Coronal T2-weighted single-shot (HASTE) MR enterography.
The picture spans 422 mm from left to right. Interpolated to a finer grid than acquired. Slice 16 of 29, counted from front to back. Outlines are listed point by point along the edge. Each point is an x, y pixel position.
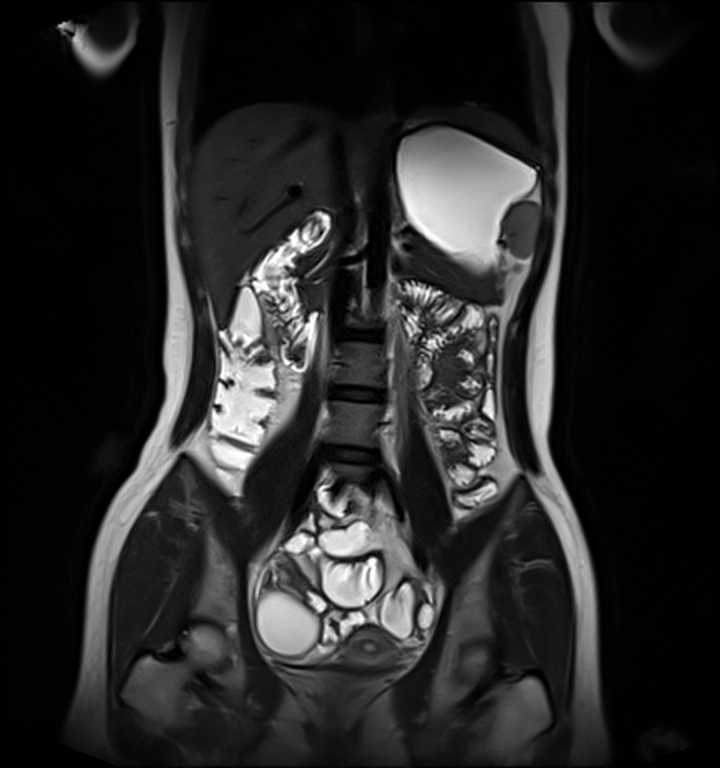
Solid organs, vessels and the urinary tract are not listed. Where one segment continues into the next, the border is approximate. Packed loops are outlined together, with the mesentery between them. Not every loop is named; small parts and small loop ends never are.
The slice passes through the stomach to the left of the midline, the duodenum on both sides of the midline, the small intestine on both sides of the midline, the ascending colon to the right of the midline, the transverse colon on both sides of the midline and the sigmoid colon.
The stomach occupies outline 422,126 469,130 513,152 539,172 533,193 512,203 505,214 499,234 505,257 487,277 468,273 459,263 424,245 400,213 396,148 402,136.
The duodenum lies in 2 separate regions: outline 316,208 325,208 333,216 329,239 309,255 300,255 291,270 291,279 301,290 305,317 310,310 319,310 313,365 309,371 300,371 280,365 276,357 278,336 262,296 256,295 250,285 250,274 260,256; outline 400,278 419,278 443,290 443,295 427,309 402,307 402,296 394,291 394,280.
The small intestine appears in 3 parts: outline 274,554 283,554 286,558 293,556 315,591 332,606 365,610 365,625 350,633 335,649 318,651 316,638 320,637 320,618 306,605 306,594 290,587 290,574 283,565 277,568 277,587 272,587 268,560; outline 326,464 333,464 337,470 334,492 353,484 347,511 359,512 369,524 369,545 351,557 322,553 312,561 303,553 286,553 282,540 308,510 315,510 316,516 320,513 314,480; outline 444,294 451,294 464,306 471,302 483,310 485,349 471,369 484,384 493,380 497,394 497,459 477,472 471,487 454,487 444,475 444,464 465,460 466,450 463,445 450,449 440,443 436,426 455,428 460,422 434,419 420,409 418,390 410,381 410,366 422,342 408,339 404,329 406,316 400,313 402,308 409,308 412,314 419,310 421,323 428,330 449,326 455,317 436,323 436,318 428,315 430,306, excluding the area inside outline 462,334 471,342 471,349 462,345 453,352 453,357 465,362 467,367 463,377 455,382 457,391 452,391 445,383 436,383 434,360.
The ascending colon lies at outline 216,330 223,330 234,344 246,350 265,342 277,366 279,401 269,410 257,459 243,471 216,467 208,457 206,422 218,373.
Transverse colon, 2 separate parts: outline 242,286 253,288 263,312 263,337 251,349 234,343 224,331 234,298; outline 492,314 499,316 499,327 495,332 495,345 490,345 488,332 486,331 488,318.
Sigmoid colon, 2 separate parts: outline 374,550 385,558 384,590 395,588 402,574 409,574 417,584 415,631 409,641 396,641 379,625 370,623 365,607 344,609 320,595 314,564 322,554 355,558; outline 482,476 491,476 497,482 497,495 471,509 458,507 452,501 452,492 471,488.